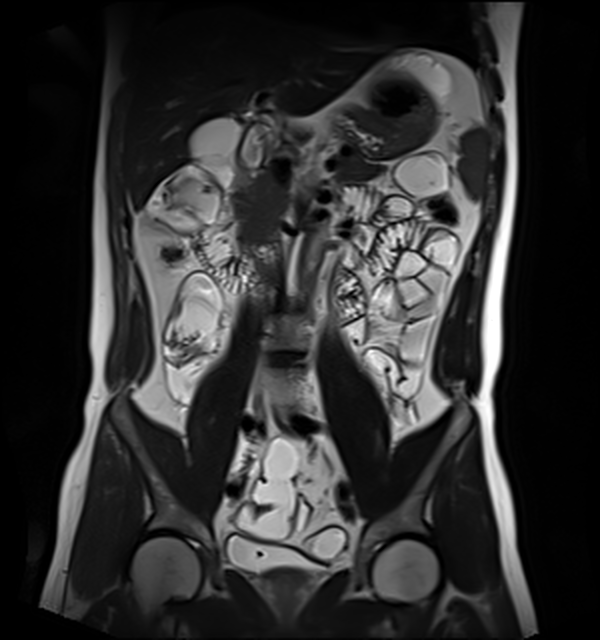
MR enterography, coronal T2-weighted HASTE.
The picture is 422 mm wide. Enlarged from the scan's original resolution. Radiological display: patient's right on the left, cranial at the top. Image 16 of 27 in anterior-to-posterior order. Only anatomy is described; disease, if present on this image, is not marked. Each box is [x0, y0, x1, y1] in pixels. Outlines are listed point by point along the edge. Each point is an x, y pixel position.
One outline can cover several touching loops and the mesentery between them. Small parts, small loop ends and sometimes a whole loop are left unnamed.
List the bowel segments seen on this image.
Seen on this image: the stomach on the left side, the duodenum, the small intestine on both sides, the cecum on the right side, the ascending colon on the right side, the transverse colon on the left side, the descending colon on the left side and the sigmoid colon on both sides.
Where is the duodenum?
Box [236, 124, 265, 173]; box [244, 242, 281, 265].
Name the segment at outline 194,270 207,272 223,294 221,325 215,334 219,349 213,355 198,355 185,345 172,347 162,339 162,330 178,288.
Ascending colon.
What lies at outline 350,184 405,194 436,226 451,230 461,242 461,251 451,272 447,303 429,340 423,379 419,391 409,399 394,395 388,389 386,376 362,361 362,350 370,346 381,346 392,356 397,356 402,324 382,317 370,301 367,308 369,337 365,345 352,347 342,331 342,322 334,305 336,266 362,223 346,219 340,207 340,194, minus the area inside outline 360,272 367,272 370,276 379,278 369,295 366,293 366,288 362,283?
Small intestine.
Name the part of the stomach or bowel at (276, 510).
Sigmoid colon.